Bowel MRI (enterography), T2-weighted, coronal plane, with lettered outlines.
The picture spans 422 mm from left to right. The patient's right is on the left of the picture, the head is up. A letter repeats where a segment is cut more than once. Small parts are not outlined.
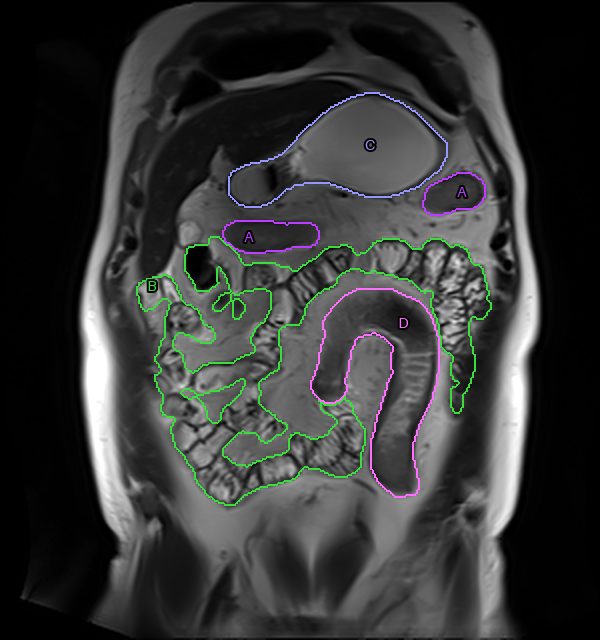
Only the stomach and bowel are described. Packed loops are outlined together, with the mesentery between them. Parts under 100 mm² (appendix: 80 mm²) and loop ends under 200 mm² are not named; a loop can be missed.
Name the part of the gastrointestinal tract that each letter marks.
A: transverse colon
B: small intestine
C: stomach
D: sigmoid colon